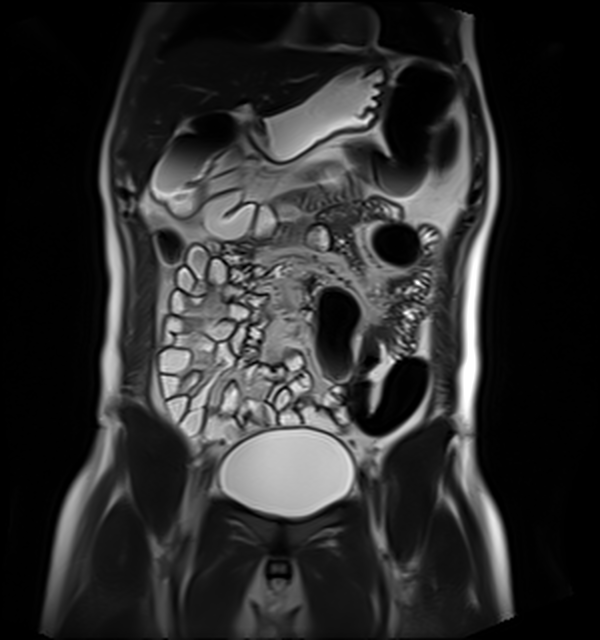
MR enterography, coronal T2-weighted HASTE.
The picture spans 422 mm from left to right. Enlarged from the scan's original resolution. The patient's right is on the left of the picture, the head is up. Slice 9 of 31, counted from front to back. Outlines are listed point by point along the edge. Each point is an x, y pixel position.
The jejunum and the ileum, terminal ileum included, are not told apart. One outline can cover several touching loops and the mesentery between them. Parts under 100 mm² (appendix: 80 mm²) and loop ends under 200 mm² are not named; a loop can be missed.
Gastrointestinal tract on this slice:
- Stomach: outline 356,62 383,62 391,70 391,81 387,84 377,121 367,133 338,135 285,165 266,161 250,147 242,131 244,122 255,122 262,114 279,112 303,100 340,68
- Small intestine: outline 340,172 355,174 366,198 393,198 405,208 405,215 374,215 359,222 357,233 361,243 375,258 373,267 356,273 333,251 318,251 303,243 268,243 257,250 255,261 264,268 285,264 285,269 279,275 256,281 253,291 263,292 267,305 273,310 273,319 261,346 261,359 266,364 283,364 288,348 297,346 313,376 311,401 316,404 332,382 343,380 349,390 349,427 343,433 326,433 309,425 274,425 250,435 235,447 216,437 202,443 199,451 192,451 170,421 158,383 156,356 160,351 162,320 170,313 166,298 176,285 172,274 184,261 188,248 206,236 215,238 224,246 237,246 246,238 263,238 269,242 284,220 297,218 308,211 291,197 280,197 274,203 276,196 323,186, excluding the area inside outline 212,288 221,292 221,299 229,308 229,315 224,315 215,323 206,323 199,332 199,339 203,344 201,349 206,354 213,354 213,359 219,364 213,371 208,371 194,363 192,348 189,345 180,345 176,338 180,334 193,332 200,325 195,317 186,319 186,312 194,306 203,308 and outline 228,368 237,368 250,384 267,382 265,397 246,397 240,391 238,382 230,377 221,388 221,403 214,407 210,403 210,392; outline 306,272 343,284 326,287 317,294 313,302 313,317 309,321 302,315 306,296 300,285 300,274; outline 418,222 431,222 441,232 445,293 423,320 417,349 392,361 382,344 366,333 366,324 384,315 384,310 374,305 366,297 366,292 377,288 388,272 405,274 412,271 412,262 420,251 418,234 412,229
- Ascending colon: outline 182,128 219,142 225,149 209,162 205,170 195,213 189,219 174,221 164,206 146,193 146,182 158,154 162,155 170,142 182,133; outline 160,224 173,226 183,238 185,253 177,265 171,259 166,259 163,263 158,259 150,230 152,226
- Transverse colon: outline 212,110 226,114 235,112 241,122 241,135 235,143 243,150 245,197 256,202 273,198 274,204 285,198 305,208 305,213 284,219 269,241 263,237 246,237 239,243 228,245 211,235 204,235 198,225 200,186 206,179 210,162 226,146 197,131 192,133 180,124; outline 416,60 437,64 455,74 457,95 451,113 433,132 429,163 417,189 409,195 392,195 366,185 346,163 342,148 344,142 367,140 377,142 382,150 386,149 382,122 394,78 406,64
- Descending colon: outline 448,118 455,120 459,126 461,159 451,173 440,177 432,161 432,142 438,133 438,126
- Sigmoid colon: outline 332,286 345,286 361,302 361,317 353,334 353,353 358,353 364,332 370,338 373,336 381,348 379,365 373,374 374,396 390,362 419,352 425,354 433,366 431,383 423,401 405,427 391,439 368,441 362,437 362,432 352,423 348,384 343,379 328,381 322,375 322,364 316,359 312,343 312,318 316,298; outline 372,220 399,220 411,226 417,234 419,251 409,265 398,267 384,263 370,249 364,226